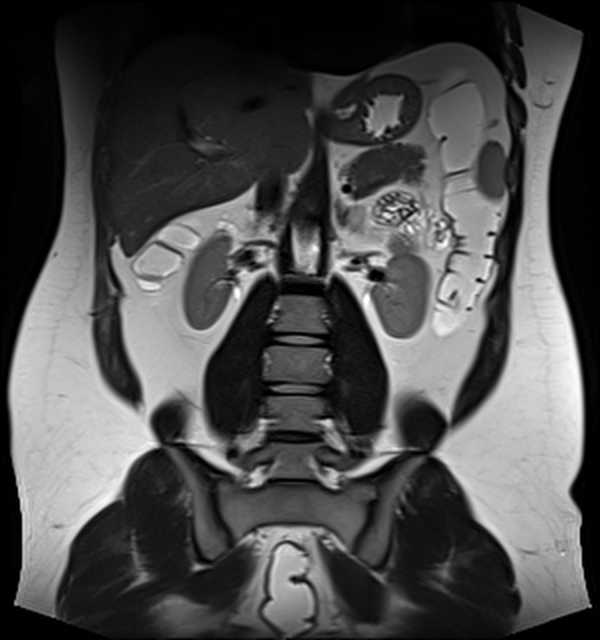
Coronal T2-weighted MRI of the abdomen and pelvis (MR enterography).
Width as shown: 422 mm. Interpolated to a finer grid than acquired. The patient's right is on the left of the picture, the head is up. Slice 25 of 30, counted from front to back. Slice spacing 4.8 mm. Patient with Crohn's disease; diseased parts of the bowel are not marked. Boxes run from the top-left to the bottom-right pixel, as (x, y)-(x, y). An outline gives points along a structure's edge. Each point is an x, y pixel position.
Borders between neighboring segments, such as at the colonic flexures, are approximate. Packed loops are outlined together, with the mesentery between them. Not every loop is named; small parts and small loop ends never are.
Seen on this image: the stomach on the left side, the small bowel on the left side, the ascending colon on the right side, the transverse colon on the left side, the descending colon on the left side and the rectum.
Bowel segments:
- Stomach: box (348, 74)-(423, 145)
- Small bowel: outline (388, 192) (407, 192) (428, 210) (443, 216) (453, 236) (451, 247) (436, 251) (426, 245) (423, 237) (404, 237) (395, 227) (376, 223) (374, 206) (378, 198)
- Ascending colon: outline (172, 220) (193, 222) (201, 243) (185, 254) (181, 267) (163, 282) (161, 291) (150, 295) (138, 287) (130, 262) (158, 230)
- Transverse colon: outline (464, 78) (473, 80) (481, 88) (485, 105) (460, 99) (451, 91) (434, 97) (446, 86)
- Descending colon: outline (446, 92) (485, 108) (483, 139) (475, 160) (475, 179) (481, 193) (501, 208) (501, 221) (495, 238) (491, 277) (485, 282) (465, 321) (451, 335) (438, 337) (430, 327) (430, 318) (438, 280) (454, 247) (454, 234) (450, 220) (440, 209) (444, 174) (436, 140) (426, 125) (426, 116) (430, 100)
- Rectum: box (258, 540)-(319, 639)